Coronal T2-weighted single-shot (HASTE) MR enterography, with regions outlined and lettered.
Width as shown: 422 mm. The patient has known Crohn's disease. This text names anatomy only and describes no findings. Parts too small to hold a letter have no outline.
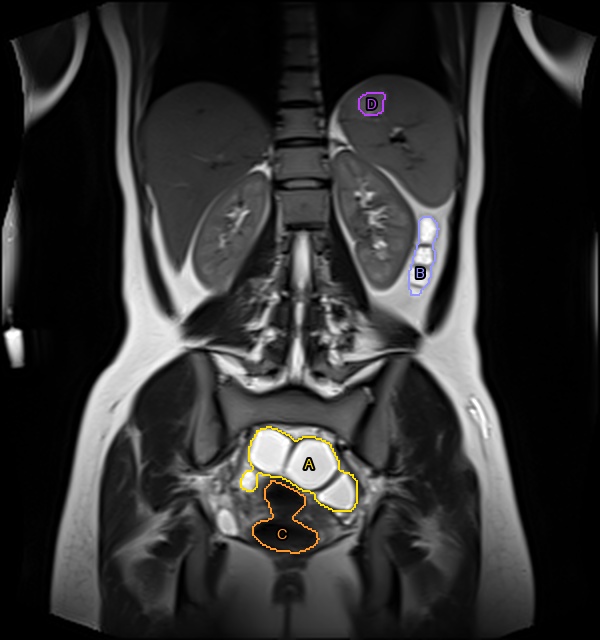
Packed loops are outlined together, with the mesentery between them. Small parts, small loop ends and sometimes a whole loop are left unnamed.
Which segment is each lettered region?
A: sigmoid colon
B: descending colon
C: rectum
D: stomach